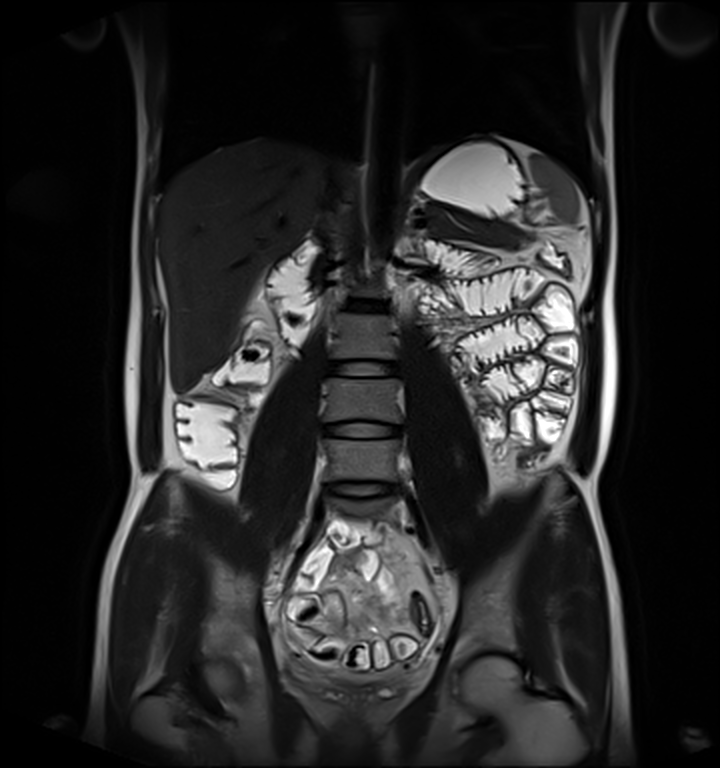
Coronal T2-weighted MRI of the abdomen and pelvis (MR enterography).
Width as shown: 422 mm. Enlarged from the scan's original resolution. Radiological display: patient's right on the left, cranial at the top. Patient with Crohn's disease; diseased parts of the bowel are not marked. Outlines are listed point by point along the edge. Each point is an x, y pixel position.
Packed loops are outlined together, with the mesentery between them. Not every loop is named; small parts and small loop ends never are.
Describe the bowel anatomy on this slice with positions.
Seen on this image: the stomach to the left of the midline, the duodenum on both sides of the midline, the small intestine on both sides of the midline, the ascending colon to the right of the midline, the descending colon to the left of the midline and the sigmoid colon to the left of the midline.
Stomach: outline (468, 138) (501, 140) (519, 158) (527, 176) (527, 201) (515, 215) (486, 221) (418, 193) (416, 180) (420, 172) (438, 154).
The duodenum appears in 2 parts: outline (306, 234) (311, 234) (319, 246) (309, 274) (319, 294) (319, 309) (307, 341) (299, 351) (292, 351) (278, 335) (276, 318) (262, 288) (268, 268); outline (420, 234) (459, 246) (463, 259) (455, 277) (444, 275) (422, 257) (416, 245).
The small intestine appears in 3 parts: outline (250, 392) (261, 392) (263, 394) (263, 401) (255, 409) (246, 409) (244, 400) (240, 397) (243, 398); outline (334, 518) (347, 520) (377, 538) (373, 547) (393, 576) (397, 603) (386, 605) (376, 588) (350, 567) (350, 558) (338, 555) (319, 591) (339, 590) (345, 602) (345, 615) (341, 621) (322, 623) (319, 629) (341, 638) (348, 648) (360, 640) (375, 638) (370, 626) (377, 628) (375, 635) (380, 638) (398, 632) (409, 634) (421, 644) (417, 657) (398, 661) (383, 671) (358, 673) (337, 659) (316, 659) (290, 647) (288, 620) (282, 611) (290, 578) (306, 552) (322, 537) (326, 524); outline (460, 246) (497, 256) (502, 268) (533, 268) (573, 294) (579, 338) (575, 395) (563, 433) (549, 447) (543, 443) (512, 445) (503, 459) (494, 457) (492, 446) (480, 435) (470, 404) (450, 371) (448, 356) (434, 343) (434, 334) (418, 309) (418, 296) (424, 286) (439, 284) (444, 276) (458, 275) (464, 259), excluding the area inside outline (468, 320) (491, 320) (491, 321) (489, 323) (484, 323) (483, 325) (476, 325) (475, 327) (468, 327).
Ascending colon: outline (254, 318) (265, 324) (269, 334) (271, 379) (265, 387) (233, 398) (239, 408) (237, 481) (227, 491) (216, 491) (182, 459) (174, 437) (172, 404) (182, 394) (216, 391) (210, 385) (210, 374) (234, 351).
The descending colon lies in 2 separate regions: outline (536, 444) (547, 446) (547, 455) (531, 471) (520, 471) (516, 467) (518, 452); outline (548, 242) (567, 254) (573, 272) (571, 279) (564, 279) (538, 265) (536, 254).
The sigmoid colon lies at outline (414, 590) (423, 594) (435, 622) (429, 639) (418, 633) (408, 613) (410, 594).